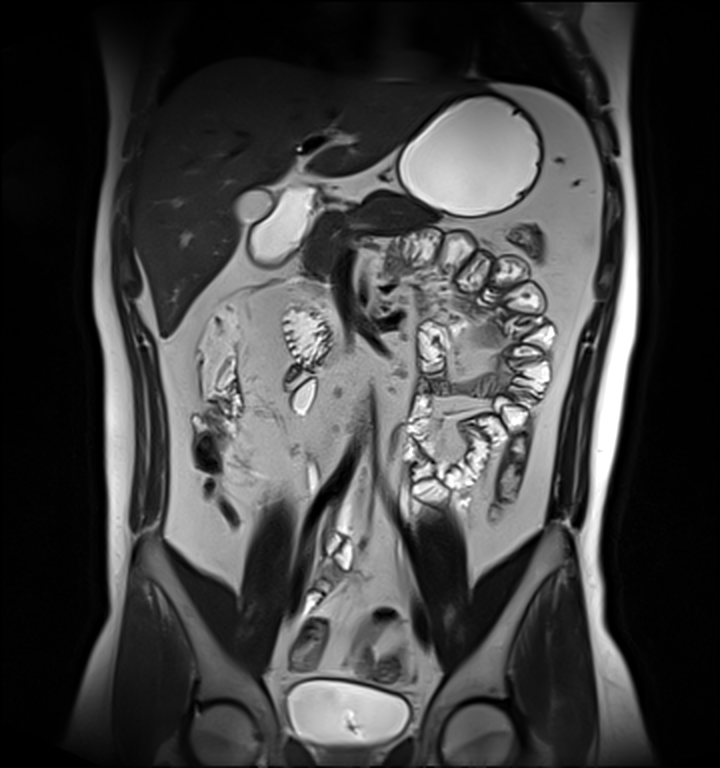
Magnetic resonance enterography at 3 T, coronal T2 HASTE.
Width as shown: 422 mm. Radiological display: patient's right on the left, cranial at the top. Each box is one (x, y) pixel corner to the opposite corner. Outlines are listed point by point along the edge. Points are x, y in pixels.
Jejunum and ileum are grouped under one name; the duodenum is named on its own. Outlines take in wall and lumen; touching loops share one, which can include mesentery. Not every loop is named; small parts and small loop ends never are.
This slice shows the stomach on the left side, the duodenum, the small intestine on both sides, the appendix on the right side, the cecum on the right side, the ascending colon on the right side, the transverse colon on both sides, the descending colon on the left side and the sigmoid colon.
Gastrointestinal tract on this slice:
- Stomach: box (396, 90) to (543, 217)
- Duodenum: box (246, 180) to (321, 269); outline 390,238 403,238 401,259 411,268 407,275 392,275 382,269
- Small intestine: box (282, 302) to (331, 417); outline 320,578 327,580 329,591 317,602 317,607 306,613 304,598 312,584; box (324, 530) to (353, 571); outline 434,224 444,232 452,228 469,230 479,249 491,252 494,260 502,254 517,254 525,260 531,268 529,279 539,284 547,296 543,315 551,318 557,328 557,341 553,349 545,352 553,377 523,431 510,433 501,445 489,446 489,459 475,485 463,492 469,496 469,511 465,515 458,515 449,499 445,507 430,509 420,505 410,491 410,470 402,463 402,438 408,435 402,426 410,415 408,404 418,387 416,330 420,322 429,318 449,330 449,349 441,356 447,362 447,373 441,377 454,384 471,384 480,374 497,374 496,354 504,349 497,345 480,349 476,345 472,333 476,316 468,311 468,302 476,299 473,293 460,293 451,279 436,273 433,263 425,269 412,269 402,259 404,236, minus the area inside outline 450,394 473,394 478,400 491,400 493,411 476,411 457,420 455,427 465,444 465,453 447,466 445,477 440,479 432,458 418,442 430,431 432,398
- Appendix: outline 206,478 215,478 219,493 239,510 241,523 237,529 232,529 226,523 226,518 216,507 215,499 202,499 202,486
- Cecum: box (188, 408) to (235, 477)
- Ascending colon: box (194, 330) to (245, 417)
- Transverse colon: box (204, 294) to (251, 335); box (504, 222) to (547, 265)
- Descending colon: outline 530,418 533,420 533,437 527,450 529,457 523,464 525,471 521,487 513,503 506,503 501,508 501,519 490,523 486,506 496,499 494,482 498,479 498,466 508,447 508,438 510,434 523,432
- Sigmoid colon: box (286, 616) to (329, 673); outline 382,606 397,610 399,619 390,621 381,637 375,640 375,657 397,648 404,640 407,642 405,679 395,685 372,683 364,677 365,673 356,675 342,665 348,646 356,639 368,614